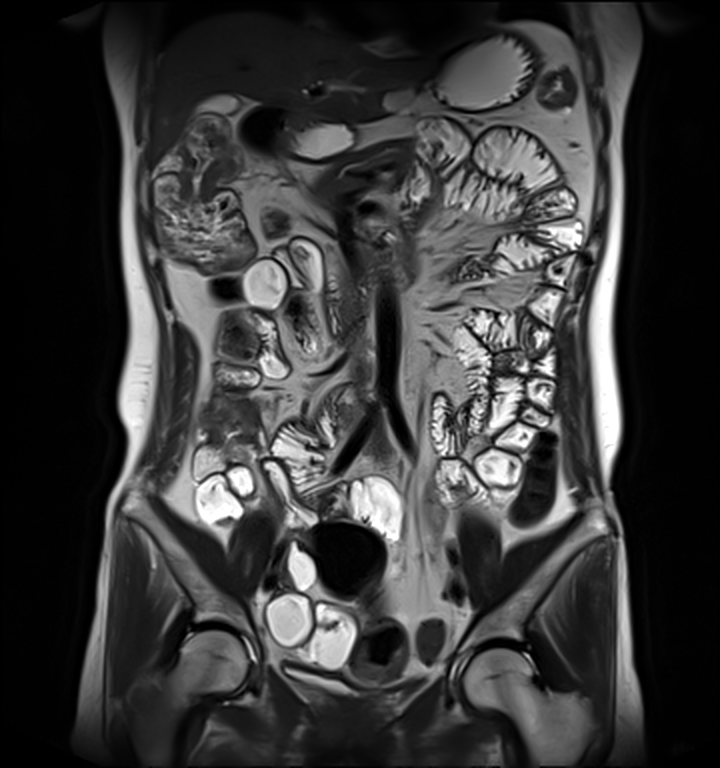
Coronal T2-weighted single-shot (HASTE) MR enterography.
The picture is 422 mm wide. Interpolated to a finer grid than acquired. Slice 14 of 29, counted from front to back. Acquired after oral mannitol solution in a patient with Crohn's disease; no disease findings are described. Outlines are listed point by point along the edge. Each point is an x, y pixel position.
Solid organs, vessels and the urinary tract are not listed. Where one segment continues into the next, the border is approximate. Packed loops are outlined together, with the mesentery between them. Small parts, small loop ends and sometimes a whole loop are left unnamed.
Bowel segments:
- Stomach: outline 288,110 308,120 345,122 359,130 359,141 349,151 323,163 290,159 280,149 288,127; outline 498,28 525,34 541,52 543,63 529,93 505,109 481,115 442,107 432,93 432,84 446,56
- Duodenum: outline 256,106 279,106 287,110 287,127 279,146 283,153 254,153 240,141 238,122; outline 406,202 423,208 417,216 417,229 411,234 415,256 413,277 402,287 393,273 384,271 373,286 363,317 355,323 346,321 343,331 334,335 326,323 324,311 326,278 339,278 346,290 353,288 364,277 376,254 384,249 384,232 398,227 406,211
- Small intestine: outline 338,386 347,386 353,392 353,403 335,447 325,452 329,483 338,478 351,482 356,476 363,478 368,474 389,478 403,500 403,533 397,541 386,539 367,523 343,513 324,515 311,529 288,529 284,523 286,504 268,489 260,475 252,442 245,437 230,439 234,434 249,434 258,422 268,434 273,434 284,420 313,412 322,398, excluding the area inside outline 324,494 325,494 325,505 323,507 320,507 318,505 318,502 320,501 320,498; outline 294,236 311,238 323,252 325,285 319,293 309,296 315,310 319,351 313,355 304,353 284,331 281,345 291,362 291,373 281,381 270,381 262,379 254,365 258,338 242,323 236,309 242,305 238,276 254,260 269,256 274,248 287,244; outline 292,540 297,540 313,558 317,570 315,583 305,593 314,602 329,602 349,610 359,622 345,665 335,671 308,661 303,647 280,645 264,623 266,602 290,589 286,550; outline 432,116 459,122 474,138 490,126 527,128 563,168 565,183 577,194 577,217 585,228 585,239 569,282 569,305 555,336 559,350 555,417 535,436 517,487 487,503 460,499 444,505 438,501 432,483 438,456 430,439 430,402 434,392 445,392 456,408 470,397 466,370 454,349 454,330 466,314 472,308 508,312 519,308 532,295 540,274 524,271 499,279 456,279 456,270 464,260 483,258 496,238 510,228 488,225 475,213 444,207 439,195 427,207 406,201 408,178 418,161 414,153 414,124, excluding the area inside outline 472,438 483,438 487,445 476,451 469,459 466,459 464,452
- Cecum: outline 232,438 249,440 257,454 257,467 251,466 257,497 237,521 214,527 206,525 194,511 192,452 198,442 227,442
- Ascending colon: outline 206,114 215,114 225,122 239,148 239,171 223,187 237,194 247,233 257,246 255,255 245,265 219,273 206,273 193,261 178,259 166,249 150,195 150,186 158,176 176,173 170,167 172,154 186,147 188,130; outline 228,310 237,310 241,323 257,338 255,355 249,361 257,368 259,381 245,394 257,408 257,423 245,435 234,433 225,441 204,443 198,437 198,420 210,399 216,371 212,367 212,340 220,316; outline 216,276 237,276 241,284 241,299 229,305 218,305 208,293 208,282
- Transverse colon: outline 268,210 279,210 285,214 289,227 283,235 270,237 264,233 260,218
- Descending colon: outline 544,430 551,430 557,436 555,461 545,473 536,475 526,469 526,462 536,436; outline 560,68 567,68 577,82 577,99 569,113 552,113 536,99 544,76
- Sigmoid colon: outline 328,520 347,520 363,526 385,546 385,563 379,574 385,580 381,599 385,615 403,624 409,644 407,665 397,679 362,679 346,663 356,632 370,618 368,610 358,603 365,587 357,595 334,597 320,585 312,532; outline 434,618 445,624 445,641 437,659 426,665 418,653 416,634 422,622; outline 554,462 557,464 557,491 545,521 531,529 516,527 508,514 524,485 526,472 541,476